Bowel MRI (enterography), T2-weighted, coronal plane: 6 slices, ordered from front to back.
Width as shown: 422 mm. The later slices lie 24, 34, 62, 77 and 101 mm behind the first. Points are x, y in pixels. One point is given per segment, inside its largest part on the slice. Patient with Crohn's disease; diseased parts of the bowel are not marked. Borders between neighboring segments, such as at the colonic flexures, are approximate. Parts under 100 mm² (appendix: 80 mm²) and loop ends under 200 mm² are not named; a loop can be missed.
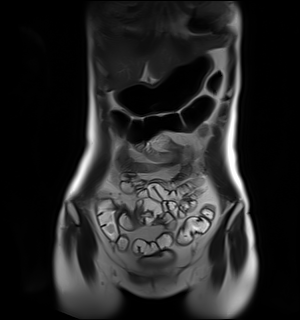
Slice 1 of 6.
Stomach (181, 84), small intestine (171, 204), cecum (107, 221), ascending colon (107, 204), transverse colon (135, 131), sigmoid colon (193, 225).
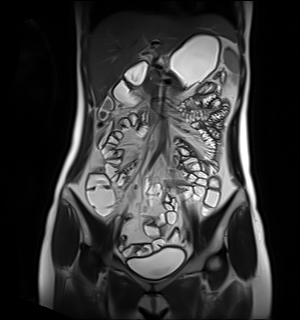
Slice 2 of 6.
Stomach (198, 56), duodenum (136, 74), small intestine (187, 194), ascending colon (99, 193), transverse colon (105, 124), descending colon (221, 81), sigmoid colon (212, 196).
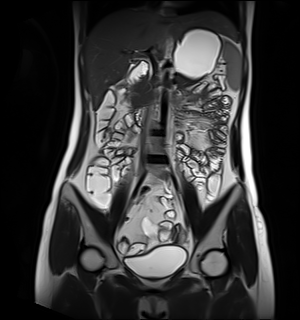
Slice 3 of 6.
Stomach (195, 54), duodenum (141, 69), small intestine (213, 166), ascending colon (98, 183), transverse colon (103, 115), descending colon (214, 179), sigmoid colon (179, 234).
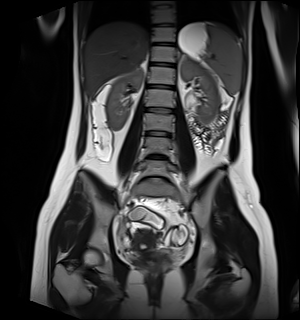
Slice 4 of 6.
Stomach (192, 39), small intestine (199, 145), ascending colon (103, 137), descending colon (227, 100), sigmoid colon (140, 213).
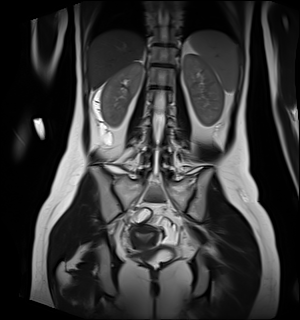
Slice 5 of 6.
Ascending colon (105, 133), sigmoid colon (171, 235), rectum (163, 254).
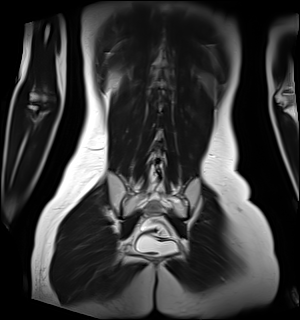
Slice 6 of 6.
Sigmoid colon (149, 224), rectum (157, 243).
Course from stomach to rectum: stomach on slices 1, 2, 3 and 4; duodenum on slices 2 and 3; small intestine on slices 1, 2, 3 and 4; cecum on slice 1; ascending colon on slices 1, 2, 3, 4 and 5; transverse colon on slices 1, 2 and 3; descending colon on slices 2, 3 and 4; sigmoid colon on slices 1, 2, 3, 4, 5 and 6; rectum on slices 5 and 6.